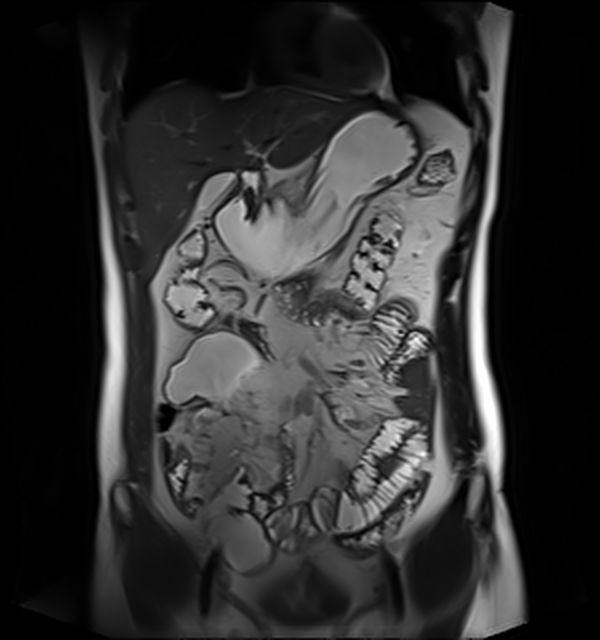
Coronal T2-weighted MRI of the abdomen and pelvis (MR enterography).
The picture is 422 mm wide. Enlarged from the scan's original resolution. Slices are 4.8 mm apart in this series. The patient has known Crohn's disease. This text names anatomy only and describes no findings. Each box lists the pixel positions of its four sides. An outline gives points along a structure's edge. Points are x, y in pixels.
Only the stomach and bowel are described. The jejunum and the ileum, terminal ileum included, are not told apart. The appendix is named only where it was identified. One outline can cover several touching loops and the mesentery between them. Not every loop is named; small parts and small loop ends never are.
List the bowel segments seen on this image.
The slice passes through the stomach on both sides of the midline, the duodenum on the patient's right, the small intestine on both sides of the midline, the cecum on the patient's right, the ascending colon on the patient's right, the transverse colon on both sides of the midline and the sigmoid colon on the patient's left.
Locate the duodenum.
Box left=238, top=168, right=265, bottom=195.
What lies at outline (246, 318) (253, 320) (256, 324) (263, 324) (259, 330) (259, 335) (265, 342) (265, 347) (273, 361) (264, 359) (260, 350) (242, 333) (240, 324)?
Transverse colon.
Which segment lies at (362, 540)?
Sigmoid colon.
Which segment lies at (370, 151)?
Stomach.